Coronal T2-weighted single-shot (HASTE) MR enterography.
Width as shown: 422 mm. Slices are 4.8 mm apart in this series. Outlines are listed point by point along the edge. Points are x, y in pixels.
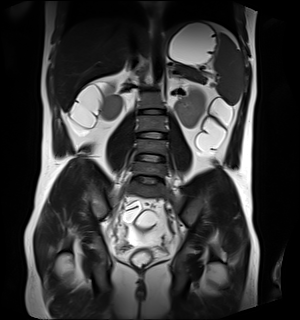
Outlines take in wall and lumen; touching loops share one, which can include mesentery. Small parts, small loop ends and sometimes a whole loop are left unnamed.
The stomach is seen at outline (193, 21) (204, 22) (216, 31) (217, 48) (208, 62) (198, 66) (185, 66) (168, 58) (166, 54) (166, 47) (174, 32).
The small intestine is seen at outline (127, 199) (137, 199) (141, 203) (141, 210) (133, 218) (133, 222) (131, 224) (125, 222) (121, 218) (124, 203).
The ascending colon lies at outline (96, 81) (111, 81) (115, 84) (116, 88) (103, 99) (96, 127) (83, 136) (80, 136) (68, 120) (68, 116) (70, 114) (70, 110) (77, 94) (86, 85).
The descending colon is seen at outline (216, 96) (222, 97) (228, 105) (233, 105) (233, 118) (217, 151) (211, 156) (201, 156) (195, 151) (193, 138) (195, 137) (197, 132) (200, 131) (200, 123) (208, 110) (207, 108) (209, 102) (212, 99) (213, 100).
Sigmoid colon: outline (144, 208) (152, 210) (157, 215) (157, 223) (148, 232) (142, 233) (135, 229) (132, 224) (134, 222) (134, 218).
Rectum: outline (141, 247) (146, 247) (150, 250) (153, 254) (153, 259) (146, 267) (139, 270) (129, 262) (129, 257).